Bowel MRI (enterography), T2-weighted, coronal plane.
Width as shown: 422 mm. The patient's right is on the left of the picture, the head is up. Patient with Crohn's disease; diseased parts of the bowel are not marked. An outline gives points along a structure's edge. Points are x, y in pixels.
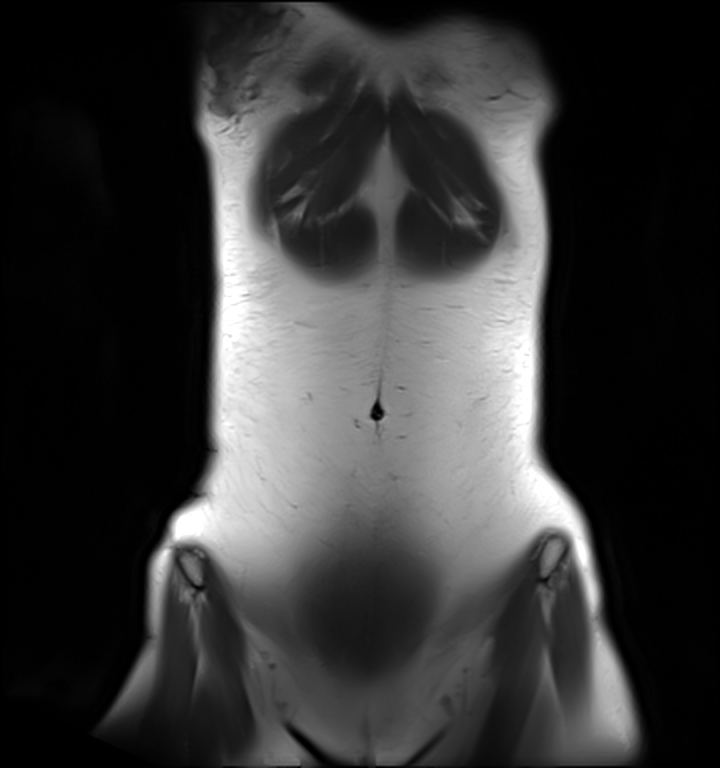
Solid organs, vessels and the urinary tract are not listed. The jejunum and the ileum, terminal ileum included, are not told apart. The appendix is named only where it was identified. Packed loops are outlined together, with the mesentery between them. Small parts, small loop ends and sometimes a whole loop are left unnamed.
None of the segments from stomach to rectum is seen here.